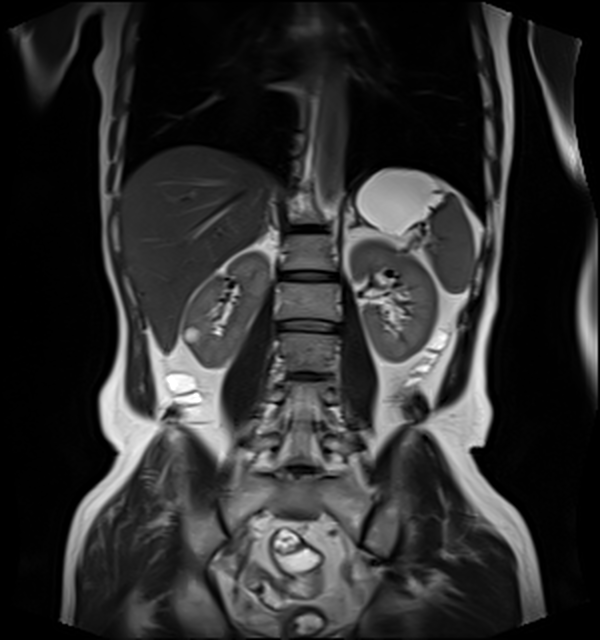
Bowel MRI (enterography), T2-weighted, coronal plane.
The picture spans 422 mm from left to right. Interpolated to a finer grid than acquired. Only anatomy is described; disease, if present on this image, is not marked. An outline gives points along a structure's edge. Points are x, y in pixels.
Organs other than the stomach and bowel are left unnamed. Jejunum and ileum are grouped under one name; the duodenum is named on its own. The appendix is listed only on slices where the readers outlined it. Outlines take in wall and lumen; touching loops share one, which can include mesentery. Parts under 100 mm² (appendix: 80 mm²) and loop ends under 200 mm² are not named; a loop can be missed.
Seen on this image: the stomach on the patient's left, the small intestine, the ascending colon on the patient's right, the descending colon on the patient's left, the sigmoid colon and the rectum.
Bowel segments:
- Stomach: outline 382,166 421,168 443,184 443,201 439,207 423,223 401,237 392,237 364,225 352,205 358,184
- Small intestine: outline 254,564 260,570 269,572 275,580 273,583 283,592 285,603 281,609 268,607 244,585 246,572
- Ascending colon: outline 170,370 185,370 195,378 203,401 193,413 186,413 168,391 164,376
- Descending colon: outline 436,328 445,328 449,332 447,347 441,352 433,369 417,385 406,387 404,380 408,377 410,366
- Sigmoid colon: outline 278,528 295,530 323,554 323,563 301,575 280,575 268,553 268,538
- Rectum: outline 320,566 323,566 323,589 319,595 307,601 298,601 295,597 284,595 282,588 274,583 278,576 301,576; outline 292,604 315,606 325,614 327,625 315,639 280,637 280,612